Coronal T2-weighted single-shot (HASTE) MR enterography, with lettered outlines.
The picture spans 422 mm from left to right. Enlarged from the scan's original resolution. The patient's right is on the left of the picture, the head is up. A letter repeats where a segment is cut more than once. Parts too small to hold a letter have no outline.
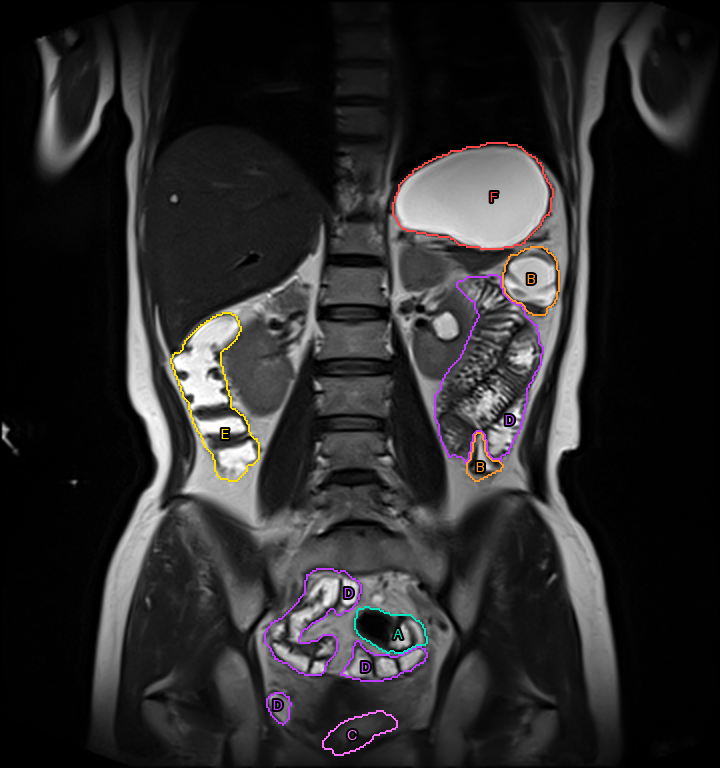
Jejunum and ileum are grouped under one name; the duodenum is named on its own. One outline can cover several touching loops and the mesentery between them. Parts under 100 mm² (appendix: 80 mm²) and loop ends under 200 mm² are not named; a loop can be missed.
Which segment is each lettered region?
A: sigmoid colon
B: descending colon
C: rectum
D: small intestine
E: ascending colon
F: stomach